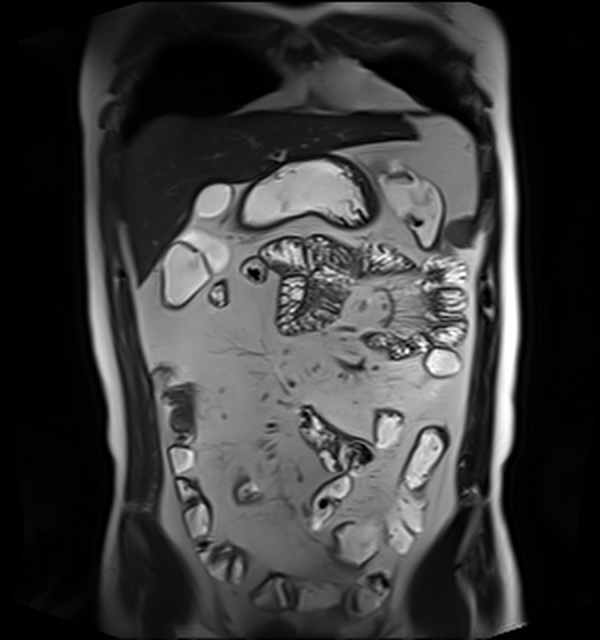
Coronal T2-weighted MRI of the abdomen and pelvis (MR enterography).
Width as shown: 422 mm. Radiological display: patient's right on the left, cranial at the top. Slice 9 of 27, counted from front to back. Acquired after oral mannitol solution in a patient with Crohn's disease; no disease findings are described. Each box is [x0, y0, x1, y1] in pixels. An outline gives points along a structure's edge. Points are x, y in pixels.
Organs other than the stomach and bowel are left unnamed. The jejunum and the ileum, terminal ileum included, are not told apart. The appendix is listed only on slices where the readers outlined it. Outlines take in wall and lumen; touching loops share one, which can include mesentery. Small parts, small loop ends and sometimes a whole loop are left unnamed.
Seen on this image: the stomach on both sides of the midline, the small intestine (jejunum and ileum) on both sides of the midline, the cecum on the patient's right, the ascending colon on the patient's right, the transverse colon on both sides of the midline, the descending colon on the patient's left and the sigmoid colon.
The stomach lies at box [234, 154, 379, 231].
The small intestine (jejunum and ileum) lies in 6 separate regions: outline 172,430 178,434 189,434 194,430 199,432 199,439 191,444 195,452 195,465 185,475 199,482 203,493 211,502 211,537 216,542 233,542 247,552 249,569 241,585 214,581 196,559 194,546 182,523 182,508 174,491 174,478 166,455 168,446 176,439; box [208, 280, 229, 307]; box [232, 474, 261, 505]; outline 312,234 331,236 346,246 359,246 362,242 387,244 413,260 416,266 434,256 453,256 461,260 467,266 463,289 467,294 465,315 469,327 465,341 457,346 463,362 459,373 436,379 424,369 421,355 392,361 383,351 370,349 362,341 366,332 391,332 405,338 426,327 424,312 428,304 418,285 422,276 415,271 385,275 368,273 351,286 335,321 319,331 282,335 274,325 278,274 268,271 263,283 252,283 240,273 240,264 274,238 305,238; box [248, 570, 393, 619]; outline 302,404 311,404 320,416 342,432 368,442 374,437 372,426 378,408 393,408 403,414 399,441 393,447 375,450 373,461 353,476 351,493 341,500 335,513 319,531 308,529 304,508 316,488 332,474 322,467 316,452 298,433 298,408.
The cecum occupies box [166, 412, 195, 433].
Ascending colon, 2 separate parts: box [152, 366, 197, 417]; box [158, 240, 213, 309].
Transverse colon, 2 separate parts: outline 190,228 203,230 225,240 229,248 229,261 219,273 214,275 204,261 204,256 189,243 178,239; outline 390,160 397,160 416,174 433,180 443,196 414,213 407,225 390,209 376,183 376,176 386,169.
The descending colon appears in 2 parts: outline 440,196 445,204 445,219 441,229 453,250 451,255 446,255 439,249 422,249 408,229 408,220; box [416, 424, 449, 445].
The sigmoid colon occupies outline 414,440 418,444 449,444 425,486 427,507 423,531 405,555 382,543 379,551 357,575 336,565 324,551 332,541 332,530 348,520 359,522 370,516 381,516 394,503 400,472.